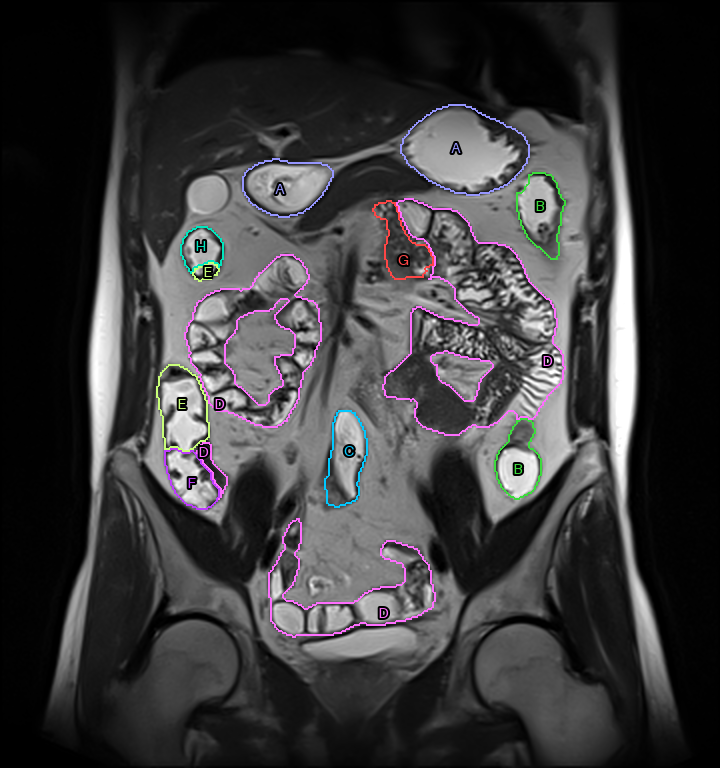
Coronal T2-weighted MRI of the abdomen and pelvis (MR enterography), with lettered outlines.
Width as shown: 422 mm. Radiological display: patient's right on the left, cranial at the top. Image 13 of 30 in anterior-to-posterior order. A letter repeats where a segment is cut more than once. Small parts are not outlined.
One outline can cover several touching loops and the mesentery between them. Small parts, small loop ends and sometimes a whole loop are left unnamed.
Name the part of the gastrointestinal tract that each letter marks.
A: stomach
B: descending colon
C: sigmoid colon
D: jejunum/ileum
E: ascending colon
F: cecum
G: duodenum
H: transverse colon